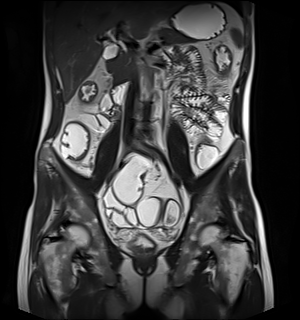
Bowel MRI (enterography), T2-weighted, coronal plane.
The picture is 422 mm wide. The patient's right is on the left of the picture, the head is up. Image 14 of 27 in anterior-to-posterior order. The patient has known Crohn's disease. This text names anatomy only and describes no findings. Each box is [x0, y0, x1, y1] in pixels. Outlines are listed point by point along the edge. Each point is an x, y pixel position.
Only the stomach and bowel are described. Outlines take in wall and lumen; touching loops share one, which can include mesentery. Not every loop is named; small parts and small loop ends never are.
Seen on this image: the stomach on the left side, the duodenum on both sides, the jejunum/ileum on both sides, the ascending colon on the right side, the descending colon on the left side, the sigmoid colon on both sides and the rectum.
{"stomach": "box [171, 1, 226, 40]", "duodenum": "box [102, 43, 120, 59]; box [109, 81, 130, 106]; outline 163,49 166,52 171,60 171,66 168,72 169,75 168,78 167,77 167,63 161,55", "jejunum/ileum": "outline 105,95 108,95 112,103 120,106 122,110 120,117 114,123 103,133 98,133 88,128 86,121 90,115 99,111 99,103; outline 108,188 109,188 110,193 117,202 124,207 132,207 135,210 139,222 134,228 121,227 111,222 107,218 102,197 106,189; box [164, 44, 230, 142]", "ascending colon": "box [59, 120, 90, 161]; box [78, 80, 98, 102]", "descending colon": "box [195, 136, 219, 170]; box [213, 44, 232, 77]", "sigmoid colon": "outline 136,156 140,156 145,160 143,194 158,197 164,202 167,199 173,199 179,204 181,213 175,225 168,227 163,225 162,222 160,221 152,227 144,227 140,223 138,213 134,207 135,205 130,206 124,205 117,201 114,195 111,193 110,187 116,177 116,173", "rectum": "box [126, 234, 156, 256]"}